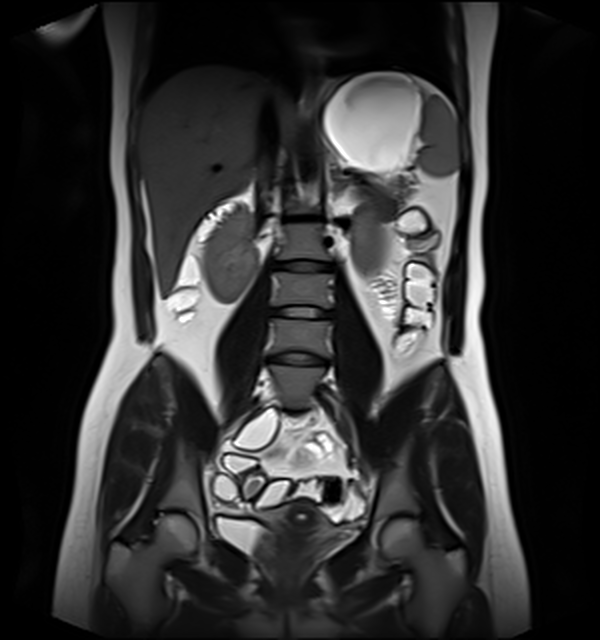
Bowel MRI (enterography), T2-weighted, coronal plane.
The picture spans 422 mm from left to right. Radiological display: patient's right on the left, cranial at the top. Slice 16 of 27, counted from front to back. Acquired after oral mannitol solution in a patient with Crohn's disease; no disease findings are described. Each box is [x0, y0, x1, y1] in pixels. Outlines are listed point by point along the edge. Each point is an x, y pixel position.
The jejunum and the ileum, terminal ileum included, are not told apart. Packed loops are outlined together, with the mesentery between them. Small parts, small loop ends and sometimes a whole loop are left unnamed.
{"stomach": "box [320, 68, 425, 179]", "duodenum": "outline 226,202 231,204 231,209 211,228 201,243 194,241 194,232 202,218", "jejunum/ileum": "outline 218,470 223,470 226,474 229,472 237,482 243,496 239,503 222,503 212,495 210,482; box [290, 432, 335, 463]; box [368, 270, 401, 319]", "ascending colon": "box [166, 252, 201, 323]", "descending colon": "box [392, 206, 441, 355]", "sigmoid colon": "outline 268,406 279,412 279,433 269,447 247,455 257,458 270,478 307,480 314,476 339,476 344,482 355,480 365,498 365,509 357,519 330,521 313,499 286,499 279,507 265,511 254,509 244,501 236,478 222,467 222,456 226,452 244,453 232,445 236,430"}